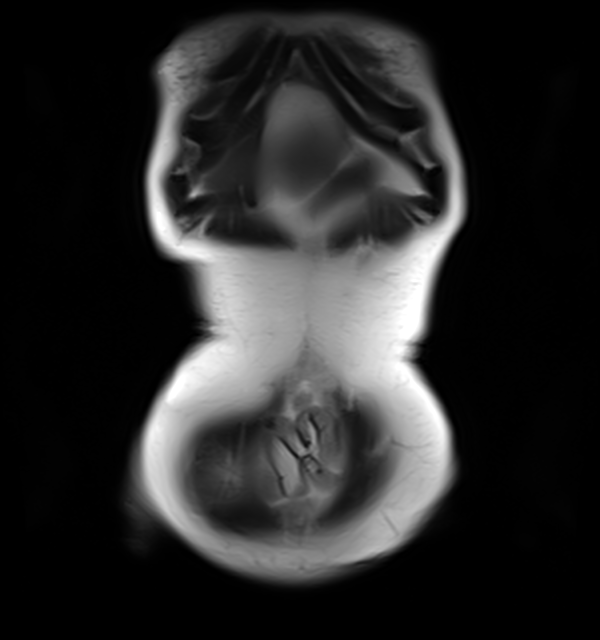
Bowel MRI (enterography), T2-weighted, coronal plane.
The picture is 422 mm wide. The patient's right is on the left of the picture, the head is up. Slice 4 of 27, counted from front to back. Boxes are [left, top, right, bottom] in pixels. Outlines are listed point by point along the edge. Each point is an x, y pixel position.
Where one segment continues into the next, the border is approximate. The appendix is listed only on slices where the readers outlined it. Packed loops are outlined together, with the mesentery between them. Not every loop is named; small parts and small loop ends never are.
This slice shows the stomach and the jejunum/ileum.
The stomach is seen at outline 362,152 373,152 383,160 385,169 381,177 369,189 308,217 304,212 310,198 344,164.
The jejunum/ileum is seen at box [266, 410, 323, 497].